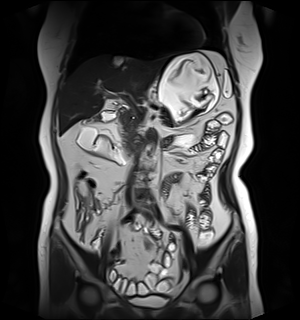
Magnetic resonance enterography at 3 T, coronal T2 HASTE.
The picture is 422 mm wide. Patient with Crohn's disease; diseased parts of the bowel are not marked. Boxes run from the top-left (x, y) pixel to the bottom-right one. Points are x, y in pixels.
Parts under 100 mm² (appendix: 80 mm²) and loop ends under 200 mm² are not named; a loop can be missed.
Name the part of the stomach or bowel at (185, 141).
Transverse colon.
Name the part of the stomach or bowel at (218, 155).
Jejunum/ileum.
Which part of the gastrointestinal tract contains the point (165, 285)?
Sigmoid colon.
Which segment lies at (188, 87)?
Stomach.
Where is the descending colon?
Box (215, 112) to (233, 124); box (222, 68) to (232, 98).
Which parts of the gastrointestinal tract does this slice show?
This slice shows the stomach, the duodenum on both sides, the jejunum/ileum on both sides, the cecum on the right side, the ascending colon on the right side, the transverse colon on both sides, the descending colon on the left side and the sigmoid colon.